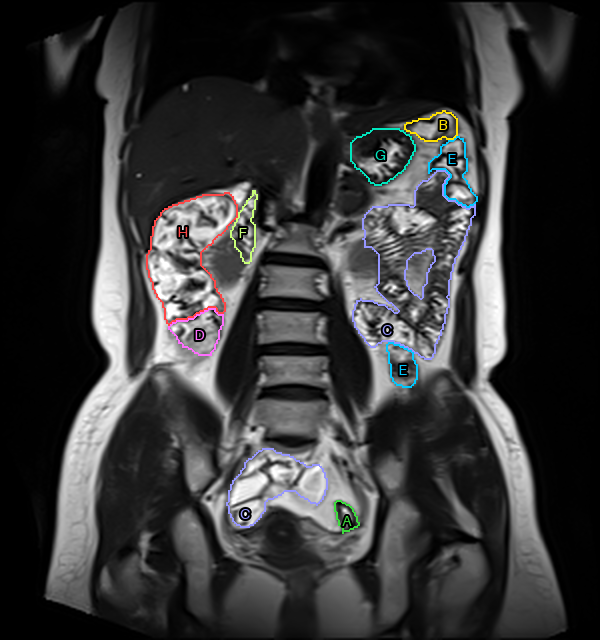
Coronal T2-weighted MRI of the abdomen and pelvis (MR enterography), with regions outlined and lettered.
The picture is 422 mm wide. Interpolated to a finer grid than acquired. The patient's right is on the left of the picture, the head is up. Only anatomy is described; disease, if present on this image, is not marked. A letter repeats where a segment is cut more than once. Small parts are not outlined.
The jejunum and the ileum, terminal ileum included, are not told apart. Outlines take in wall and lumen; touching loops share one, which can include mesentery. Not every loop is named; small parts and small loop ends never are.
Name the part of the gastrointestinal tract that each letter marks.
A: sigmoid colon
B: transverse colon
C: small intestine
D: cecum
E: descending colon
F: duodenum
G: stomach
H: ascending colon